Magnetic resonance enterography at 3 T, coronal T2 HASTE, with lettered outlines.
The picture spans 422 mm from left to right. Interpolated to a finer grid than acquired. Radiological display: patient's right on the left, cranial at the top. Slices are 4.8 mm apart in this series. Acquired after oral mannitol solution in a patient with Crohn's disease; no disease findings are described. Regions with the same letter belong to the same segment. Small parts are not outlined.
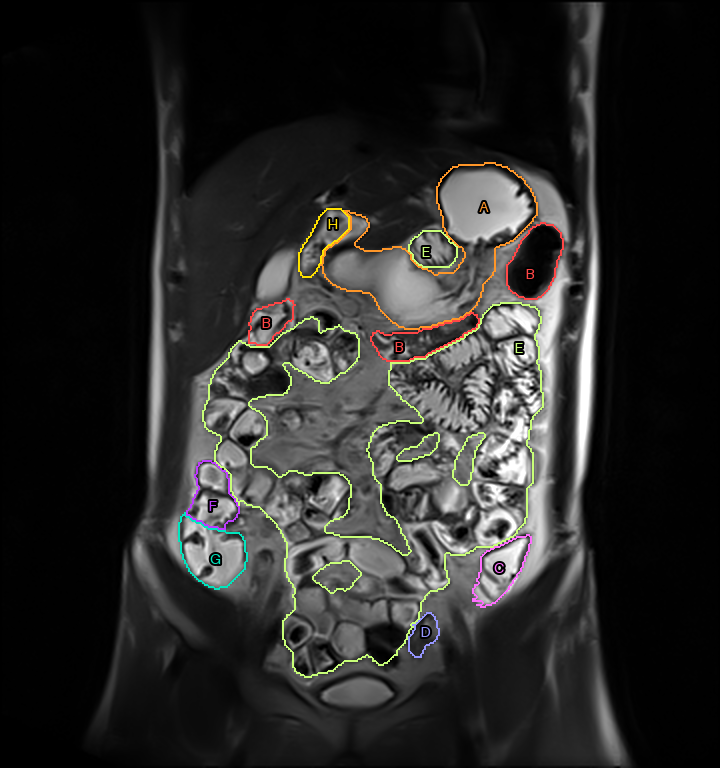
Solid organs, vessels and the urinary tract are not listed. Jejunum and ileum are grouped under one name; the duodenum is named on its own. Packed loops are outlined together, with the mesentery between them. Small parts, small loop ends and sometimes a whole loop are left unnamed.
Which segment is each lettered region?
A: stomach
B: transverse colon
C: descending colon
D: sigmoid colon
E: jejunum/ileum
F: ascending colon
G: cecum
H: duodenum